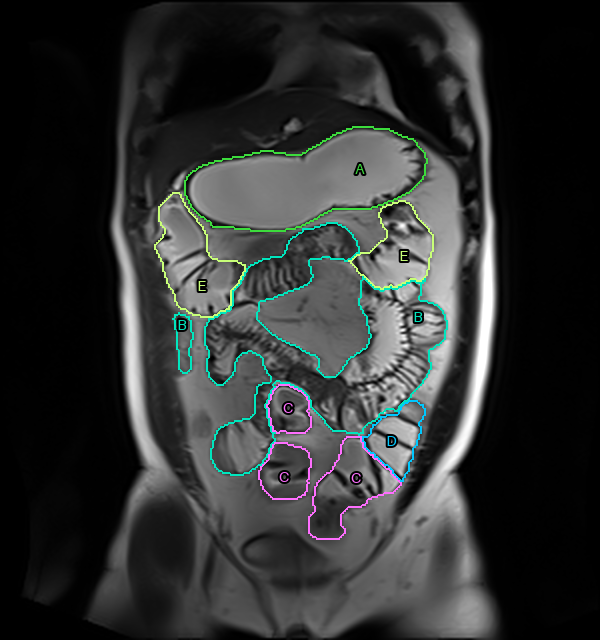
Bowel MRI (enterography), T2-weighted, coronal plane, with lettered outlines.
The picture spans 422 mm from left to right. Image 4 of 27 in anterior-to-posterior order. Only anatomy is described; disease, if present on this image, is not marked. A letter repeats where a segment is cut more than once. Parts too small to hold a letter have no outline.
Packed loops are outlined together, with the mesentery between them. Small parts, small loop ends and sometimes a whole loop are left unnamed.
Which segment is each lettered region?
A: stomach
B: small intestine
C: sigmoid colon
D: descending colon
E: transverse colon